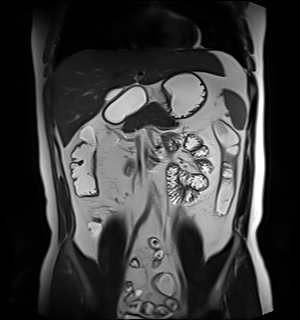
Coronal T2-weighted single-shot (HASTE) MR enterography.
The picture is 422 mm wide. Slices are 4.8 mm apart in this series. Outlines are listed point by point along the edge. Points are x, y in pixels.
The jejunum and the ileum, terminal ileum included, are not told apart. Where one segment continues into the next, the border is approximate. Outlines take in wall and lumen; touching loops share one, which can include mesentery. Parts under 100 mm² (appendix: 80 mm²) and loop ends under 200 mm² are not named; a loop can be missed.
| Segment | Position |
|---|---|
| stomach | outline 133,85 139,85 146,89 148,94 147,102 136,112 127,116 119,124 111,124 105,121 102,116 105,106 119,92; outline 179,72 192,72 200,77 207,89 207,98 204,104 192,115 178,119 171,116 161,105 167,102 162,88 163,81 |
| duodenum | outline 129,162 132,164 134,171 131,175 127,176 123,173 123,169 125,165; outline 165,133 169,133 170,135 171,140 167,145 165,145 163,141 |
| small intestine (jejunum and ileum) | outline 90,222 102,224 101,231 99,232 99,234 96,237 94,237 88,229 88,224; outline 126,281 131,281 135,289 142,289 143,291 140,296 141,300 150,301 158,305 162,304 166,298 174,298 179,303 179,308 172,315 164,317 147,316 130,311 124,301 124,284; outline 134,257 139,262 138,267 132,267 129,264 130,260; outline 149,237 156,237 159,240 163,251 163,257 159,265 156,267 152,266 154,251 148,244; outline 171,132 192,133 198,136 208,148 207,158 213,165 212,171 207,175 209,182 208,186 200,193 198,199 189,205 182,203 174,205 167,197 165,170 169,163 174,162 189,173 196,174 199,172 193,156 182,146 180,146 172,153 168,153 166,151 163,142 165,146 171,142 |
| ascending colon | outline 86,125 90,125 95,130 98,141 95,155 95,172 99,193 97,196 79,197 74,192 72,180 70,177 70,153 73,148 81,141 78,133 |
| descending colon | outline 215,119 222,119 229,124 240,138 239,152 236,158 235,192 227,213 222,216 218,216 214,209 214,199 216,197 221,170 221,152 212,129 212,122 |
| sigmoid colon | outline 161,272 169,272 175,279 177,289 172,297 167,297 161,294 151,284 152,278 |